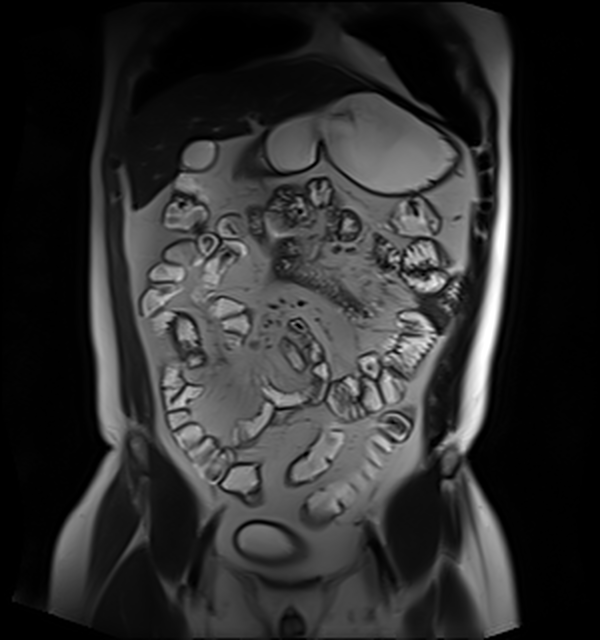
Coronal T2-weighted MRI of the abdomen and pelvis (MR enterography).
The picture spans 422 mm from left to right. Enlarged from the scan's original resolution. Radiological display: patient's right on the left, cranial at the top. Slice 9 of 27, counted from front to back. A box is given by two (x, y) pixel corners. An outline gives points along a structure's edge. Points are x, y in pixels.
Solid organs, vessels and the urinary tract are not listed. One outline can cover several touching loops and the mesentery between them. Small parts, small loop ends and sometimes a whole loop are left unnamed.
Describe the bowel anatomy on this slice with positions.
This slice shows the stomach on both sides of the midline, the small intestine on both sides of the midline, the transverse colon on both sides of the midline and the sigmoid colon on both sides of the midline.
The stomach is seen at box (234, 88)-(461, 197).
The small intestine lies in 2 separate regions: outline (230, 212) (239, 214) (243, 220) (241, 239) (247, 246) (247, 255) (240, 257) (223, 274) (215, 293) (235, 298) (253, 312) (253, 327) (243, 343) (230, 345) (220, 322) (208, 313) (206, 304) (190, 299) (192, 286) (200, 283) (199, 269) (187, 268) (181, 291) (167, 304) (170, 310) (189, 314) (199, 328) (207, 363) (193, 369) (184, 365) (181, 369) (188, 382) (203, 386) (203, 393) (189, 404) (191, 419) (222, 444) (230, 441) (238, 420) (258, 413) (264, 401) (264, 384) (271, 384) (282, 392) (293, 392) (310, 383) (310, 368) (301, 373) (294, 371) (280, 351) (280, 340) (288, 331) (286, 324) (290, 318) (299, 316) (307, 322) (311, 333) (325, 350) (332, 380) (348, 374) (357, 376) (360, 372) (356, 358) (360, 354) (383, 354) (390, 347) (390, 338) (398, 331) (396, 314) (404, 308) (415, 308) (416, 296) (397, 273) (382, 271) (374, 261) (372, 248) (378, 236) (400, 250) (416, 238) (427, 236) (437, 240) (451, 258) (449, 271) (461, 274) (461, 293) (445, 331) (417, 366) (399, 403) (386, 405) (351, 423) (336, 419) (323, 403) (304, 405) (291, 414) (287, 423) (266, 427) (255, 441) (239, 450) (243, 461) (232, 461) (229, 473) (217, 482) (222, 491) (196, 475) (166, 427) (158, 387) (160, 368) (164, 365) (162, 350) (150, 322) (138, 313) (138, 298) (148, 285) (148, 268) (160, 261) (162, 250) (168, 244) (195, 238) (202, 232) (213, 232) (218, 220); outline (312, 176) (327, 176) (331, 180) (335, 191) (343, 198) (341, 207) (349, 208) (359, 216) (361, 235) (357, 241) (349, 243) (330, 241) (325, 207) (315, 210) (317, 219) (309, 227) (298, 225) (289, 233) (302, 244) (319, 248) (315, 265) (337, 280) (369, 312) (365, 317) (350, 319) (341, 307) (317, 289) (289, 281) (273, 289) (266, 287) (272, 256) (264, 253) (250, 235) (246, 227) (246, 210) (250, 206) (263, 208) (276, 186) (301, 186).
Transverse colon, 2 separate parts: box (160, 174)-(211, 235); box (386, 196)-(441, 237).
The sigmoid colon appears in 3 parts: box (218, 460)-(263, 509); outline (324, 428) (339, 428) (345, 432) (345, 441) (339, 453) (329, 469) (311, 483) (288, 487) (284, 483) (288, 464) (303, 454); outline (410, 404) (419, 408) (419, 417) (407, 441) (396, 445) (385, 456) (383, 465) (357, 486) (359, 491) (355, 499) (341, 515) (317, 529) (304, 525) (300, 521) (300, 508) (304, 500) (318, 488) (325, 488) (342, 480) (353, 480) (360, 473) (364, 461) (364, 446) (376, 420) (388, 410) (399, 410).